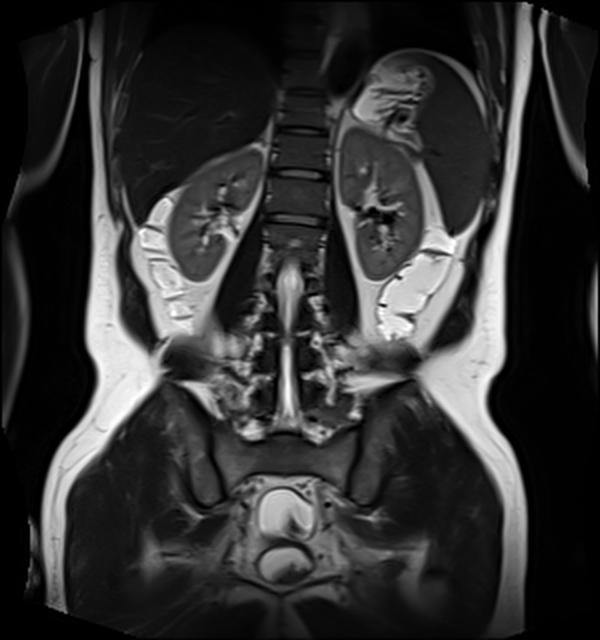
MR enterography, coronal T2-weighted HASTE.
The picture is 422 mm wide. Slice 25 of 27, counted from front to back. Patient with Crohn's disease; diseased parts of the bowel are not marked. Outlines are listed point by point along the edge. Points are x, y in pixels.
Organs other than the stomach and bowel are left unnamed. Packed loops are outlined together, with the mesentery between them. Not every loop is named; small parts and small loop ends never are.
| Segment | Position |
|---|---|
| stomach | outline 394,52 409,54 429,72 427,93 415,115 409,121 389,125 368,125 354,119 350,104 366,81 370,66 378,58 |
| ascending colon | outline 162,196 173,200 173,209 167,220 167,241 171,261 185,278 185,299 193,308 193,331 189,335 168,317 164,300 150,277 148,262 136,237 138,226 144,223 152,206 |
| descending colon | outline 432,216 439,218 457,240 449,273 425,309 417,314 413,333 405,339 384,341 376,329 374,315 378,292 382,284 418,251 426,220 |
| sigmoid colon | outline 274,486 293,486 313,502 317,529 307,543 270,541 260,535 256,506 260,496 |
| rectum | outline 276,542 305,544 315,558 315,569 293,585 272,585 262,581 254,569 254,560 |